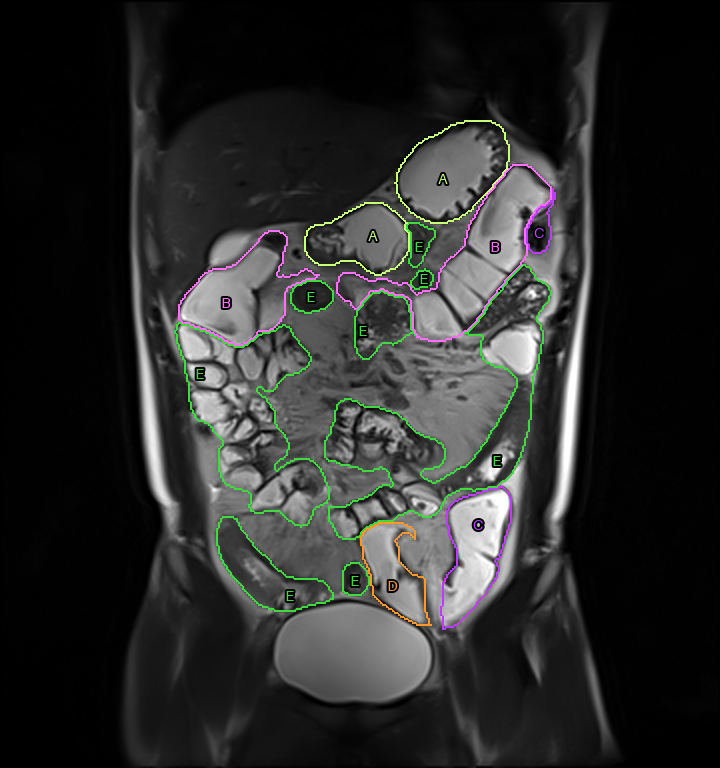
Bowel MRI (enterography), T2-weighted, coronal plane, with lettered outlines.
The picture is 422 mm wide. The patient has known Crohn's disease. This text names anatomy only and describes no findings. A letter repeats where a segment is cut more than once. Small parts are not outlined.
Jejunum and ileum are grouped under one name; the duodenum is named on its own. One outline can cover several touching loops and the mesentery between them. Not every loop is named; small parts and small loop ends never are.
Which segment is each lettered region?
A: stomach
B: transverse colon
C: descending colon
D: sigmoid colon
E: jejunum/ileum